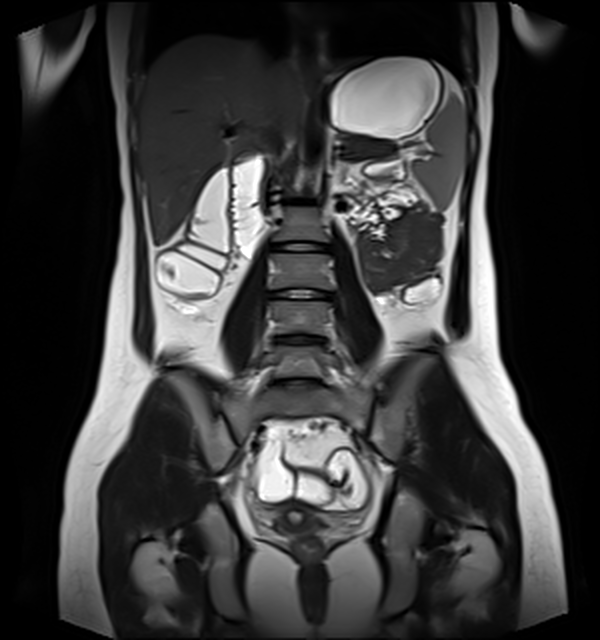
Bowel MRI (enterography), T2-weighted, coronal plane.
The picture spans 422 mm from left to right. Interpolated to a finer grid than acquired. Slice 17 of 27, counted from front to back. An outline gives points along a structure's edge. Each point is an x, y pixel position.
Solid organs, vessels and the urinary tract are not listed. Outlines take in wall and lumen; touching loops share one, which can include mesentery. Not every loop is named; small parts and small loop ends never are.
The slice passes through the stomach, the duodenum on the right side, the small intestine on the left side, the ascending colon on the right side, the descending colon on the left side and the sigmoid colon on both sides.
Bowel segments:
- Stomach: outline 390,54 423,56 441,72 443,97 431,119 421,131 397,141 372,139 334,129 328,123 326,111 326,96 334,80 354,66
- Duodenum: outline 242,152 261,152 267,160 259,198 267,229 251,259 236,257 230,245 230,172 226,168
- Small intestine: outline 360,174 384,182 405,180 441,222 441,257 435,269 415,281 400,285 395,292 395,303 391,305 380,305 368,291 360,269 356,232 348,225 350,192 344,180 346,176 361,178
- Ascending colon: outline 216,168 225,168 229,172 229,267 223,274 219,291 209,299 198,301 195,315 184,315 168,305 166,294 156,283 154,260 160,250 182,237 202,182
- Descending colon: outline 368,158 397,158 407,162 403,166 405,179 384,181 364,177 360,168; outline 434,270 441,274 443,280 441,295 425,307 408,307 402,303 400,290
- Sigmoid colon: outline 270,436 279,438 285,446 285,457 294,466 302,468 323,468 334,448 351,448 369,482 369,503 359,511 352,511 344,509 338,499 316,511 299,503 262,501 256,493 252,458